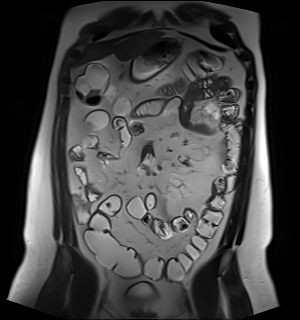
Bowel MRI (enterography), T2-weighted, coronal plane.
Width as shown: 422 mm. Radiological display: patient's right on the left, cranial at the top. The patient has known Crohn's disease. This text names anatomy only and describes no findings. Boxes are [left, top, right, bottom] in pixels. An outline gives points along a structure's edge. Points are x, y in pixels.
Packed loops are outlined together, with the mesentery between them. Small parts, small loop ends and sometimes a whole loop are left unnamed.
Seen on this image: the stomach, the small bowel on both sides, the cecum on the right side, the transverse colon on both sides, the descending colon on the left side and the sigmoid colon on both sides.
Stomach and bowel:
- Stomach: box [129, 37, 182, 83]
- Small bowel: outline 88,134 93,134 98,137 97,147 88,148 83,145 82,151 84,154 84,159 82,161 72,161 68,155 69,149 76,144 81,144 83,139; outline 74,166 81,166 85,168 88,181 101,193 99,199 94,202 89,202 87,200 84,193 84,187 74,172; box [84, 109, 110, 129]; box [97, 151, 117, 164]; outline 212,74 229,77 232,82 231,85 241,92 241,95 237,101 239,106 238,117 242,120 237,177 234,189 224,195 225,204 221,209 212,209 207,207 205,202 211,195 212,181 217,177 224,175 220,167 225,158 225,147 222,143 225,135 219,129 218,121 213,119 204,109 205,104 210,99 196,101 190,113 190,118 193,121 203,123 214,130 214,133 210,135 197,133 183,127 179,121 178,112 171,110 167,113 162,112 155,116 144,116 140,118 138,120 144,128 143,132 138,135 133,135 129,145 124,148 121,147 119,133 112,127 111,124 111,121 115,116 127,118 131,111 141,102 161,97 158,93 158,90 163,85 182,81 186,87 198,78 203,78, excluding the area inside outline 183,92 184,92 183,93 183,95 182,96 180,96 178,94 181,94; outline 150,192 154,193 156,196 156,205 148,211 154,217 167,221 176,216 180,216 185,208 190,208 195,211 198,219 191,223 185,231 176,232 168,239 160,238 148,226 144,225 139,219 131,216 125,207 129,200 134,196 140,196 143,199; box [137, 141, 154, 173]; box [178, 155, 190, 166]
- Cecum: box [73, 195, 91, 224]
- Transverse colon: box [74, 63, 116, 106]; box [111, 97, 131, 115]; box [183, 49, 224, 79]
- Descending colon: outline 206,208 221,211 223,213 223,217 216,227 214,235 206,240 206,247 200,251 197,258 191,259 187,256 185,248 190,243 190,239 195,233 196,224
- Sigmoid colon: outline 112,194 122,197 122,207 116,215 110,218 112,223 112,233 118,239 119,243 133,248 143,261 153,256 158,256 166,261 172,257 175,257 180,252 184,252 186,256 193,261 190,270 181,281 169,282 163,278 155,281 144,274 135,278 125,279 97,261 95,253 86,246 83,234 89,225 90,217 96,209 98,203